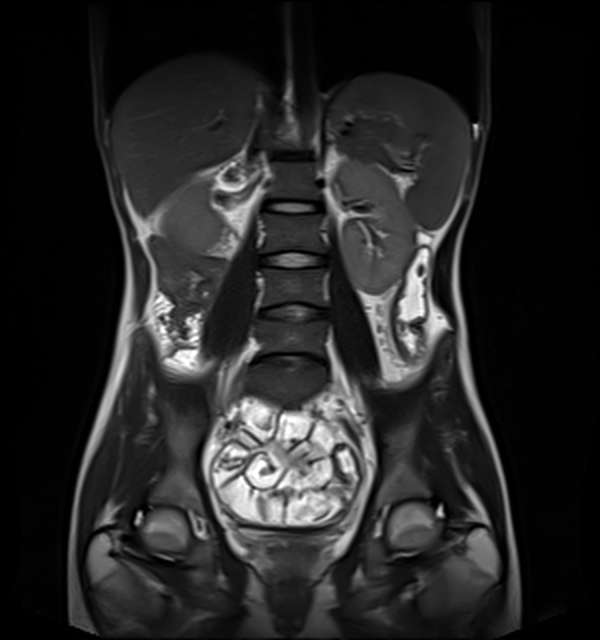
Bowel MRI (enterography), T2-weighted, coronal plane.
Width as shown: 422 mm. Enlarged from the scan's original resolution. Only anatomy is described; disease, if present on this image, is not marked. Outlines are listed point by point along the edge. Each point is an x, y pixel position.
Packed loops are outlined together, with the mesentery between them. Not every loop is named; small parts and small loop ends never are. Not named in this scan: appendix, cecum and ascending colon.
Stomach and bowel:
- Small intestine: outline 150,236 161,238 163,249 170,254 183,250 202,260 211,258 225,264 225,281 203,318 201,353 195,367 183,373 170,373 164,367 162,338 156,322 148,313 150,298 158,289 160,273 158,254 150,247; outline 244,398 255,398 274,412 305,410 325,420 333,436 329,452 333,475 344,482 351,480 357,486 353,499 347,505 343,504 339,519 313,529 256,527 246,523 243,517 220,501 212,485 210,468 214,456 232,437 240,417 240,402, not counting the area inside outline 272,440 275,440 284,452 293,456 297,462 295,467 284,467 282,462 275,455 272,455 271,451 260,449
- Descending colon: outline 416,230 423,230 433,238 427,276 429,313 423,324 425,351 417,361 408,363 396,351 388,312 404,270 416,251
- Sigmoid colon: outline 336,444 347,444 353,450 361,466 361,477 357,481 344,481 334,473 330,452